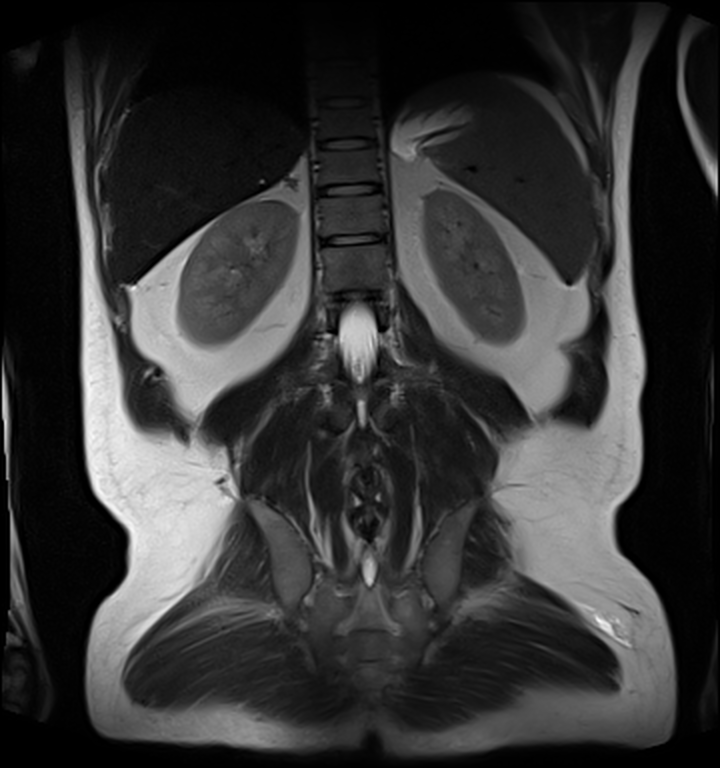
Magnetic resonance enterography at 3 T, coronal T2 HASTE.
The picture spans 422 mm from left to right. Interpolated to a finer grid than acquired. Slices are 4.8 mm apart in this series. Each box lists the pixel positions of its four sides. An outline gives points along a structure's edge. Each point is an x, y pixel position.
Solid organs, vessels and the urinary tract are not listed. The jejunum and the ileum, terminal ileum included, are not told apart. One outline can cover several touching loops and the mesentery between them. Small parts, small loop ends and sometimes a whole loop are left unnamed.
This slice shows the stomach.
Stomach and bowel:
- Stomach: box left=386, top=100, right=475, bottom=161